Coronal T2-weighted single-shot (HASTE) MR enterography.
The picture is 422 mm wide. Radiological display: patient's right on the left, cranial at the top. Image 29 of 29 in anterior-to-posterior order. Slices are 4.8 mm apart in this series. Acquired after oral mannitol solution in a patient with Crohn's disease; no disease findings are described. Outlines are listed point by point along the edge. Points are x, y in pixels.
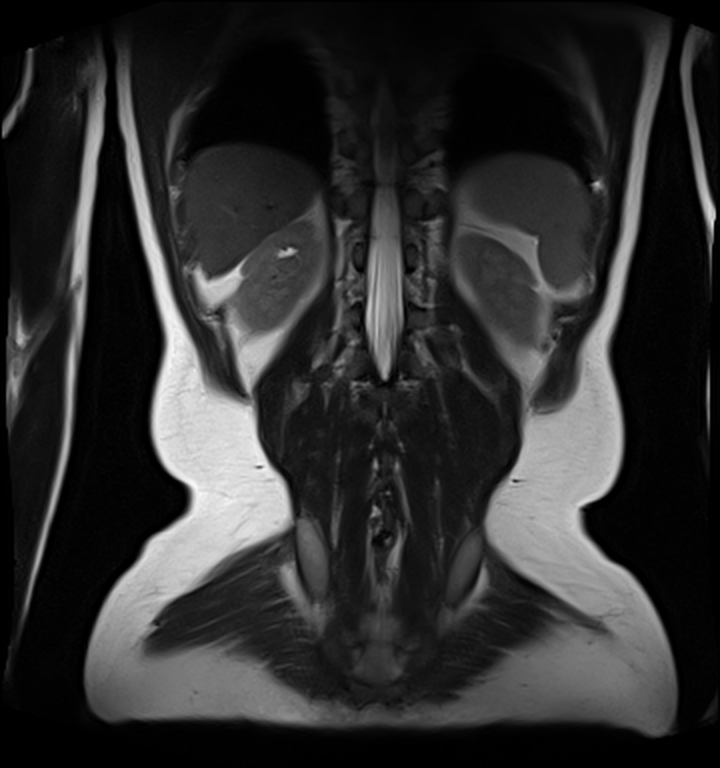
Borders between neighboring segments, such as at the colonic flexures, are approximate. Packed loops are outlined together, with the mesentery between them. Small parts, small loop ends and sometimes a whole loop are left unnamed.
None of the segments from stomach to rectum is seen here.